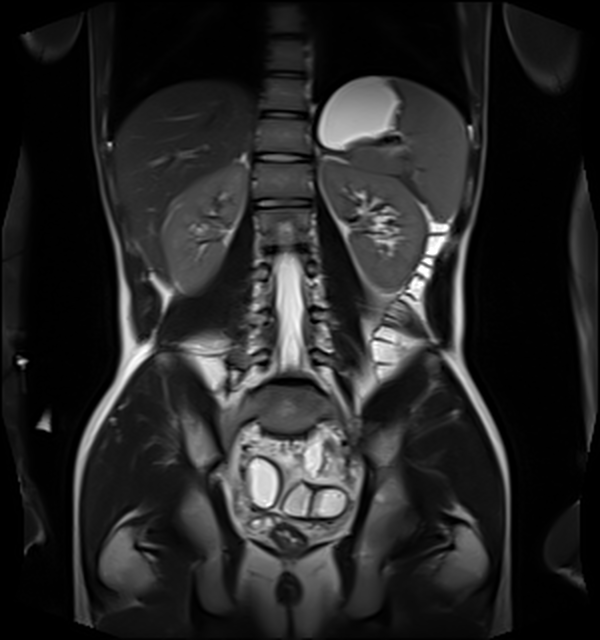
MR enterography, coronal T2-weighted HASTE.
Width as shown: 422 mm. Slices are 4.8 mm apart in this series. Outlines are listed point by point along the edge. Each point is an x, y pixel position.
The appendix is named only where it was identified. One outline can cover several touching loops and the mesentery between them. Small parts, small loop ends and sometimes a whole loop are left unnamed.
Stomach: outline 364,74 387,76 401,94 403,107 399,116 399,135 381,143 360,143 341,153 320,147 314,135 314,124 322,104 340,84.
Jejunum/ileum: outline 312,442 321,442 323,453 339,460 337,471 320,471 312,475 304,467 304,450.
The descending colon lies at outline 418,202 427,204 434,220 447,222 449,231 441,251 435,256 431,277 427,280 419,309 408,315 399,326 399,365 391,375 380,377 376,373 378,362 370,351 370,336 382,321 390,302 404,289 424,255 424,240 428,235 428,228.
Sigmoid colon, 2 separate parts: outline 252,456 267,456 281,468 283,489 271,509 260,511 248,499 242,472; outline 300,480 343,488 351,498 349,509 333,521 300,521 284,515 280,509 282,498.
The rectum occupies outline 278,524 289,524 307,536 307,545 297,555 284,555 270,539 270,530.